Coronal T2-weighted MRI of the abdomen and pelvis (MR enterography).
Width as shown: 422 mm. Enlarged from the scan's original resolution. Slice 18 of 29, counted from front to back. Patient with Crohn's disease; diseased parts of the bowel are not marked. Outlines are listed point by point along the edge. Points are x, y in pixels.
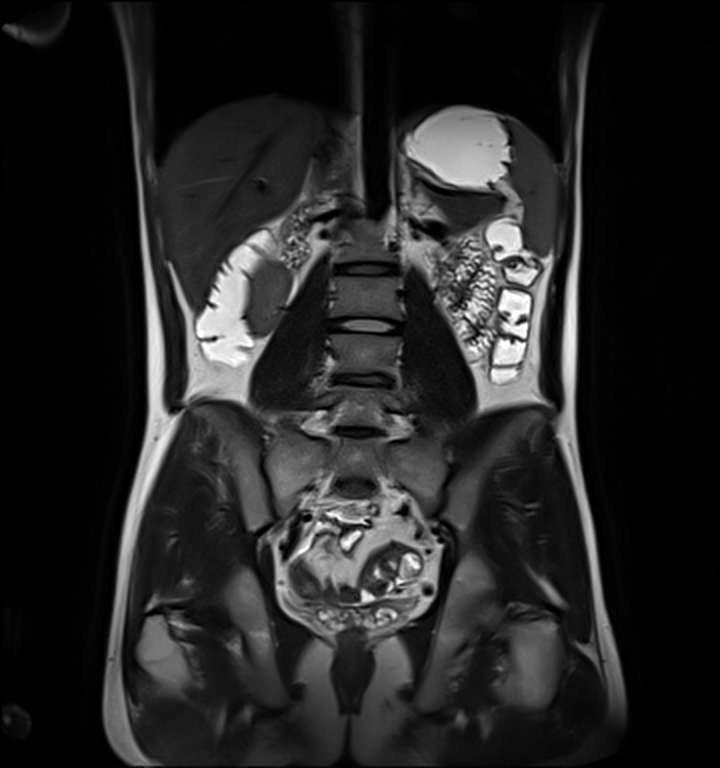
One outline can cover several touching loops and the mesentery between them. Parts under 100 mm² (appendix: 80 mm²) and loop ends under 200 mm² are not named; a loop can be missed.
This slice shows the stomach on the left side, the duodenum on the right side, the small intestine on both sides, the ascending colon on the right side, the descending colon on the left side and the sigmoid colon.
The stomach is seen at outline (448, 104) (489, 108) (507, 122) (513, 134) (515, 157) (505, 189) (474, 193) (444, 185) (402, 153) (402, 136) (424, 116).
The duodenum lies at outline (300, 204) (309, 208) (303, 239) (309, 242) (311, 255) (303, 267) (288, 269) (280, 261) (278, 226).
Small intestine, 3 separate parts: outline (392, 538) (401, 538) (406, 546) (415, 548) (423, 560) (421, 573) (393, 591) (377, 597) (362, 591) (359, 603) (338, 607) (331, 603) (312, 603) (288, 585) (290, 566) (299, 562) (324, 588) (328, 574) (335, 576) (336, 592) (342, 591) (342, 582) (357, 588) (360, 570) (366, 560) (378, 548) (389, 544), minus the area inside outline (390, 556) (397, 558) (395, 569) (390, 569) (388, 567) (388, 564) (390, 563); outline (322, 514) (336, 522) (369, 526) (349, 555) (340, 551) (335, 537) (322, 537) (300, 553) (300, 542) (306, 528); outline (462, 234) (479, 238) (497, 272) (495, 333) (481, 359) (472, 359) (456, 335) (432, 285) (430, 252).
The ascending colon lies at outline (254, 228) (265, 228) (275, 238) (273, 253) (257, 260) (249, 278) (247, 319) (257, 336) (257, 345) (249, 361) (239, 367) (216, 365) (202, 357) (192, 320) (206, 299) (220, 262).
The descending colon lies at outline (502, 214) (517, 218) (523, 245) (543, 269) (529, 288) (533, 311) (527, 353) (519, 375) (507, 385) (494, 385) (488, 379) (488, 354) (496, 339) (496, 298) (506, 282) (482, 232) (492, 218).
The sigmoid colon occupies outline (344, 506) (375, 508) (371, 525) (336, 521) (324, 513) (328, 508).